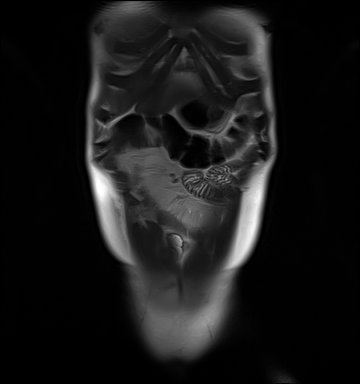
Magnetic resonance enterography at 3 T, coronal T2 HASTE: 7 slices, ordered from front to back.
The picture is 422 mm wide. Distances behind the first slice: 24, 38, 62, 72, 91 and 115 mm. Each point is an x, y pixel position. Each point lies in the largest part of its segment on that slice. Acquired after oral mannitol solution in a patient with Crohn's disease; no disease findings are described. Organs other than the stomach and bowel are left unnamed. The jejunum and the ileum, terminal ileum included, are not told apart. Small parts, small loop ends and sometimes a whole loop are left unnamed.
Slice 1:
Stomach (196, 115), small bowel (235, 173), transverse colon (195, 153).
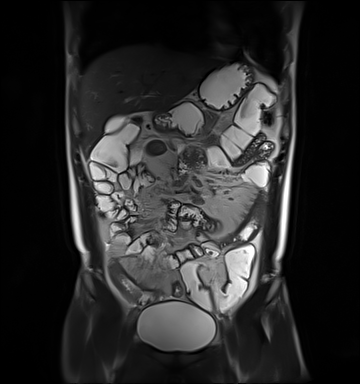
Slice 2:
Stomach (221, 89), small bowel (248, 230), transverse colon (247, 123), descending colon (239, 262), sigmoid colon (196, 292).
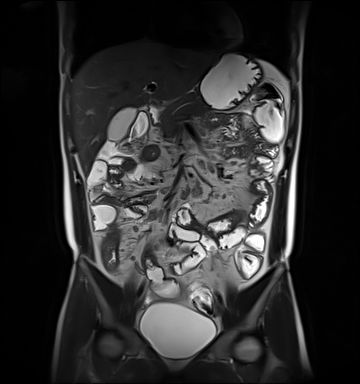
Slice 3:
Stomach (234, 77), duodenum (154, 110), small bowel (263, 207), cecum (97, 227), ascending colon (105, 213), transverse colon (113, 153), descending colon (268, 112), sigmoid colon (203, 299).
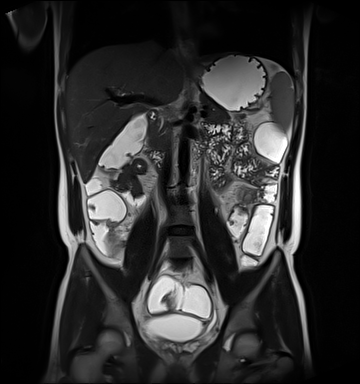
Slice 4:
Stomach (234, 81), duodenum (156, 157), small bowel (273, 188), cecum (105, 241), ascending colon (129, 142), descending colon (258, 230), sigmoid colon (167, 295).
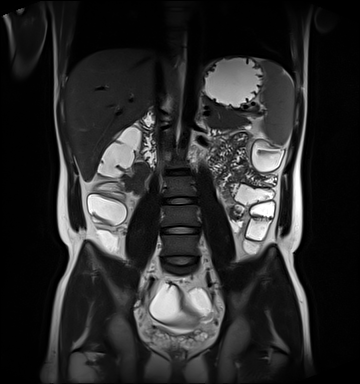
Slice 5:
Stomach (232, 82), duodenum (148, 152), small bowel (259, 197), cecum (108, 235), ascending colon (106, 205), descending colon (262, 214), sigmoid colon (160, 308), rectum (182, 315).
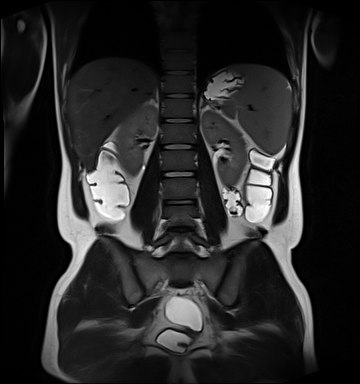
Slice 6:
Stomach (224, 85), small bowel (226, 196), ascending colon (111, 194), descending colon (258, 194), rectum (185, 313).
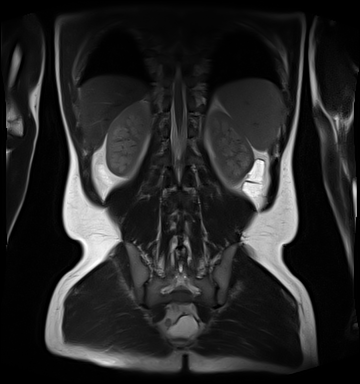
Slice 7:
Descending colon (252, 186), rectum (186, 325).
In order along the tract: stomach (slices 1, 2, 3, 4, 5 and 6); duodenum (slices 3, 4 and 5); small bowel (slices 1, 2, 3, 4, 5 and 6); cecum (slices 3, 4 and 5); ascending colon (slices 3, 4, 5 and 6); transverse colon (slices 1, 2 and 3); descending colon (slices 2, 3, 4, 5, 6 and 7); sigmoid colon (slices 2, 3, 4 and 5); rectum (slices 5, 6 and 7).